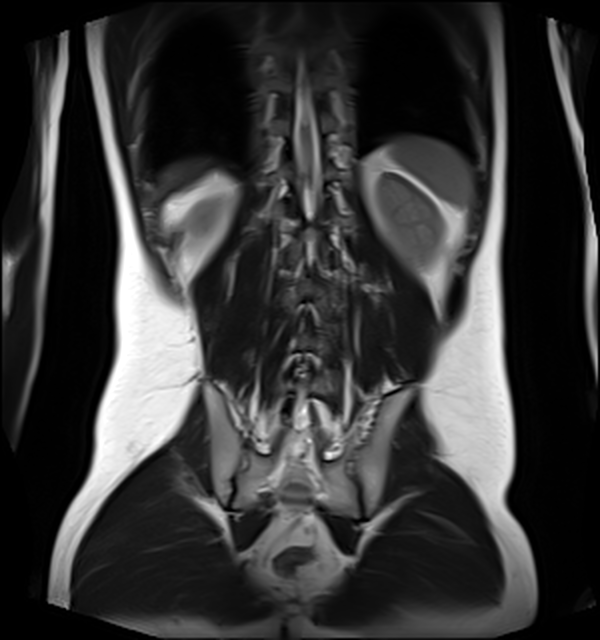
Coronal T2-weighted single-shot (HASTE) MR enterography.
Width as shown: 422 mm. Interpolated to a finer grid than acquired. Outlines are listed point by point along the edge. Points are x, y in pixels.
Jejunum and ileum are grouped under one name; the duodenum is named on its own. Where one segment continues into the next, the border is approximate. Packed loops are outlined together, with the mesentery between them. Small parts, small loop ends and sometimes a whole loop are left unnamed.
The slice passes through the rectum.
The rectum lies at outline (294, 546) (309, 546) (317, 554) (317, 559) (309, 565) (302, 565) (297, 570) (297, 579) (288, 581) (272, 573) (270, 562) (280, 550).